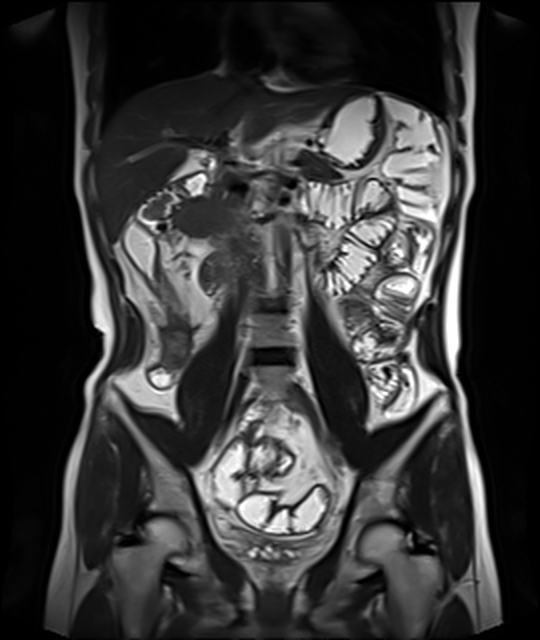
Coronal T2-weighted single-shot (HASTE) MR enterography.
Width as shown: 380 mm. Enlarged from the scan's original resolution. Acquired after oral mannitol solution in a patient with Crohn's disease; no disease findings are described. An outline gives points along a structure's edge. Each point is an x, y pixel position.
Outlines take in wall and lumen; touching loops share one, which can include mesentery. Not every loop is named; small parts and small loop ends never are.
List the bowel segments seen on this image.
This slice shows the stomach on the patient's left, the duodenum on the patient's right, the jejunum/ileum on both sides of the midline, the cecum on the patient's right, the ascending colon on the patient's right, the transverse colon on both sides of the midline, the descending colon on the patient's left and the sigmoid colon.
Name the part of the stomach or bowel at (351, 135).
Stomach.
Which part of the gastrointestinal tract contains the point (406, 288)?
Jejunum/ileum.
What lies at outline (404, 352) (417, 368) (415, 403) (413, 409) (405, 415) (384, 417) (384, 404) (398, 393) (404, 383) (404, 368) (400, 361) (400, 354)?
Descending colon.
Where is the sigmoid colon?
Outline (246, 474) (255, 474) (259, 478) (260, 490) (279, 490) (283, 499) (278, 506) (291, 506) (314, 484) (325, 484) (331, 492) (331, 503) (323, 521) (317, 529) (305, 535) (270, 535) (248, 527) (234, 513) (234, 506) (242, 495) (242, 478); outline (282, 442) (293, 450) (295, 467) (287, 477) (276, 477) (268, 481) (260, 475) (260, 470) (264, 466) (274, 465) (276, 448).
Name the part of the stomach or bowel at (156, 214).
Duodenum.
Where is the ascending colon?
Outline (132, 220) (139, 222) (157, 240) (161, 269) (173, 288) (179, 305) (191, 314) (191, 333) (195, 338) (193, 345) (176, 343) (160, 335) (160, 322) (168, 314) (152, 293) (148, 282) (130, 265) (122, 249) (122, 232).